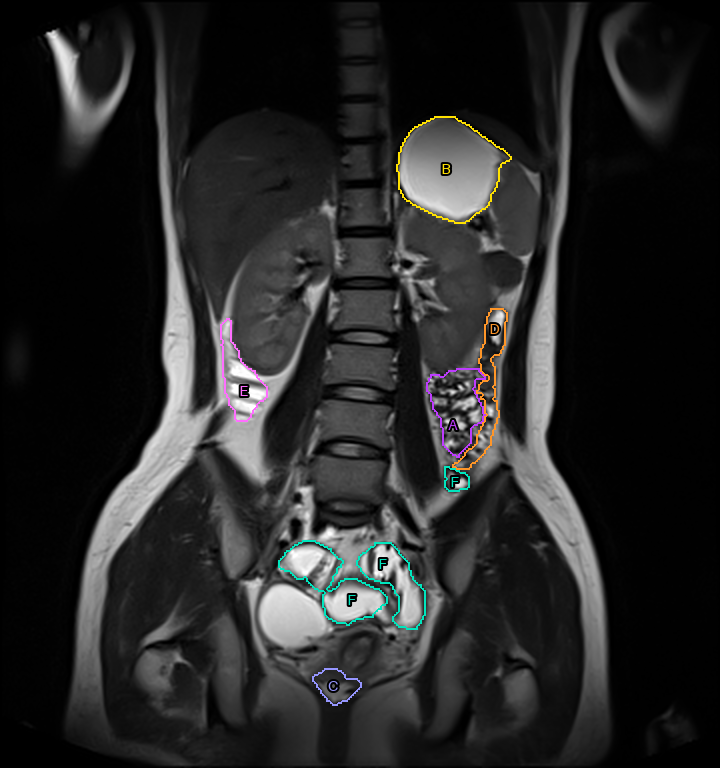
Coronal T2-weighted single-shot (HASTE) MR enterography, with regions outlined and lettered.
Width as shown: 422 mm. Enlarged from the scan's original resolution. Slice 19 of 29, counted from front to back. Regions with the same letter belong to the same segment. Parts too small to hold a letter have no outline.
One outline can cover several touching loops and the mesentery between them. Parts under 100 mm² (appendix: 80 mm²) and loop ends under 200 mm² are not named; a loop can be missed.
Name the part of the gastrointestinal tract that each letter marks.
A: small bowel
B: stomach
C: rectum
D: descending colon
E: ascending colon
F: sigmoid colon